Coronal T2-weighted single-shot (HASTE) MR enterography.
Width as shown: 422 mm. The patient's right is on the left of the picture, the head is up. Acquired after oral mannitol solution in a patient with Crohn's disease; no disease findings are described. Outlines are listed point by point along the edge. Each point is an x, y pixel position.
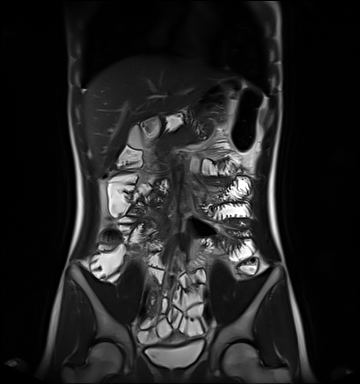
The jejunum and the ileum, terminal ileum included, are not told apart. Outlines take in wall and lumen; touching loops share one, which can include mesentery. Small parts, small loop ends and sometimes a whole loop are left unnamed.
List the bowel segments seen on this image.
Seen on this image: the stomach, the duodenum, the small intestine on both sides of the midline, the cecum on the patient's right, the ascending colon on the patient's right, the transverse colon on both sides of the midline, the descending colon on the patient's left and the sigmoid colon.
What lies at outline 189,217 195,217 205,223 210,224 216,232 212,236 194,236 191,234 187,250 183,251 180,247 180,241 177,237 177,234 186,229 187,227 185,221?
Sigmoid colon.
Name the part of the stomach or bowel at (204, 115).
Stomach.
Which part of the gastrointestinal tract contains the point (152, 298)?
Small intestine.
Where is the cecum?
Outline 97,261 111,261 122,264 119,268 119,276 115,282 102,281 91,273 89,262.